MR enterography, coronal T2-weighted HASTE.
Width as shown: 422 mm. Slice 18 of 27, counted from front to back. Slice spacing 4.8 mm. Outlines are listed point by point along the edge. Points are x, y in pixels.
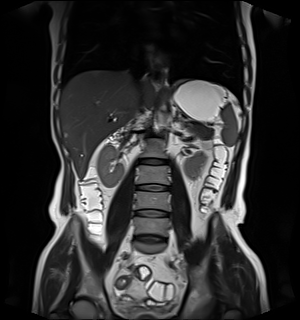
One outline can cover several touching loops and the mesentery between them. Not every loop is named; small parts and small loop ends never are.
The stomach lies at outline 191,79 203,79 219,84 225,88 227,92 227,100 215,121 202,122 192,119 174,103 171,96 173,91 179,84.
Duodenum: outline 129,123 130,123 131,128 123,135 121,139 121,145 118,148 115,148 110,143 106,141 106,138 110,134.
Jejunum/ileum, 2 separate parts: outline 131,272 132,273 131,281 125,290 125,293 131,296 134,301 132,302 129,300 118,300 114,294 113,284 118,277 123,275 129,276 132,273; outline 146,298 159,302 164,302 165,301 167,302 168,301 169,303 165,304 160,307 151,306 148,310 146,310 144,308 141,307 138,302 139,301 142,301.
The ascending colon is seen at outline 90,165 96,169 98,186 102,192 103,199 103,224 97,240 94,240 87,234 87,221 79,199 78,181 85,175.
The descending colon occupies outline 217,136 220,138 228,151 227,170 208,211 206,213 202,213 198,208 198,195 213,160 213,139.
The sigmoid colon is seen at outline 140,264 144,264 151,269 153,279 166,283 172,283 175,286 175,295 170,301 159,301 149,298 146,293 143,280 139,280 135,276 135,269.